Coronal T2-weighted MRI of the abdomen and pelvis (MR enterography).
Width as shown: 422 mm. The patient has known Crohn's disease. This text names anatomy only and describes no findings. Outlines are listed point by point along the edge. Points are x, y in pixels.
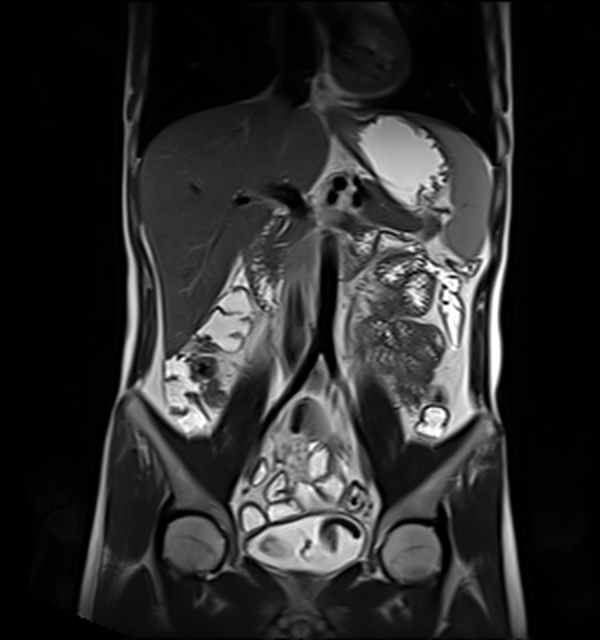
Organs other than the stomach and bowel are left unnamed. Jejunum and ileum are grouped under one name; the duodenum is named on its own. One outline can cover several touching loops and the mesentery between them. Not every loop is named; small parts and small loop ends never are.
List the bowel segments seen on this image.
This slice shows the stomach on the left side, the duodenum on both sides, the small bowel on both sides, the cecum on the right side, the ascending colon on the right side, the transverse colon on the left side, the descending colon on the left side and the sigmoid colon on the left side.
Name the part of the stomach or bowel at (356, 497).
Sigmoid colon.
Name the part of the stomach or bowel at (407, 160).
Stomach.
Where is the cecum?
Outline 166,354 177,354 187,360 189,375 201,384 199,401 207,414 207,427 201,433 186,435 178,425 180,416 170,411 164,399 160,360.
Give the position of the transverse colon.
Outline 426,260 433,260 438,266 451,266 461,276 459,295 463,302 465,319 461,328 461,343 457,349 450,345 442,314 438,311 440,282 424,267.
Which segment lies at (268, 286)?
Duodenum.
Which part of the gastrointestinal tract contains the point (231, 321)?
Ascending colon.